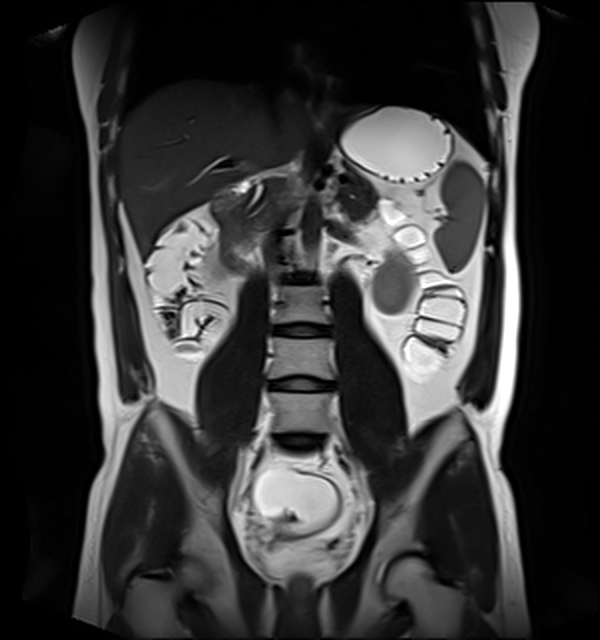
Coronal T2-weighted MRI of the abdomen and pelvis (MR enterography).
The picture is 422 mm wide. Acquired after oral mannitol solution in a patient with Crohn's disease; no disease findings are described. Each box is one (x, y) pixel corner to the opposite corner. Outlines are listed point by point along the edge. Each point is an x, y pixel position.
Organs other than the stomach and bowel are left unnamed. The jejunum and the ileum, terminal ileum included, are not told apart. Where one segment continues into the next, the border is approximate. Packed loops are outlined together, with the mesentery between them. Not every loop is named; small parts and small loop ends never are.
Seen on this image: the stomach to the left of the midline, the duodenum to the right of the midline, the jejunum/ileum to the right of the midline, the cecum to the right of the midline, the ascending colon to the right of the midline, the transverse colon to the left of the midline, the descending colon to the left of the midline, the sigmoid colon and the rectum.
Stomach: box (336, 104) to (453, 183).
The duodenum is seen at outline 248,176 255,180 255,189 244,195 229,211 221,214 227,235 235,244 235,257 241,256 253,266 249,273 238,277 220,261 220,250 216,241 220,226 212,221 208,204 228,186.
The jejunum/ileum is seen at box (174, 298) to (227, 359).
The cecum lies at box (152, 302) to (179, 339).
The ascending colon lies at box (142, 216) to (209, 303).
Transverse colon: box (376, 198) to (399, 225).
The descending colon occupies outline 400,208 414,224 425,230 433,265 463,290 467,302 465,329 455,344 453,355 425,383 408,379 402,371 400,346 410,333 420,288 414,266 392,241 390,226.
The sigmoid colon is seen at box (252, 460) to (301, 519).
The rectum is seen at box (286, 470) to (341, 537).